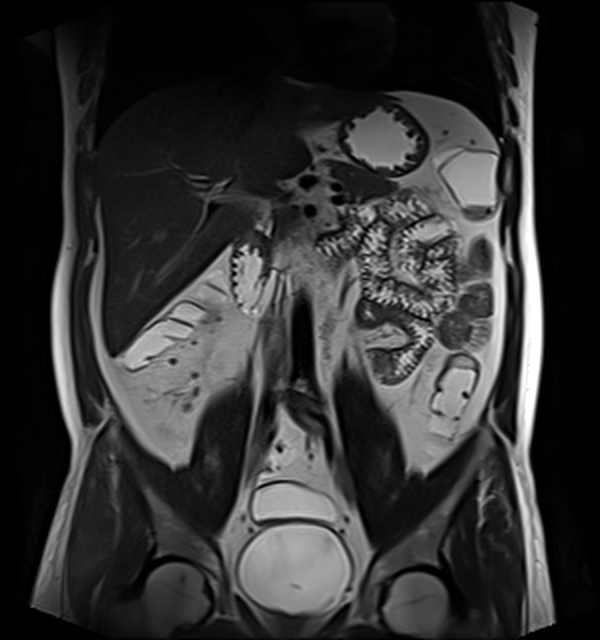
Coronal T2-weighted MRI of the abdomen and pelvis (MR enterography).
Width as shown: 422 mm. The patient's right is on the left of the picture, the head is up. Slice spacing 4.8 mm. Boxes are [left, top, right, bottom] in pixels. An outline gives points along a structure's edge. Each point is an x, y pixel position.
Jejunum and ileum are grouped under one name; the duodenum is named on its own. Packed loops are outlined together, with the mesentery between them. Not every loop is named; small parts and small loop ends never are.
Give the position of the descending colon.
Box [428, 352, 479, 443]; box [432, 146, 499, 221]; box [470, 234, 491, 267].
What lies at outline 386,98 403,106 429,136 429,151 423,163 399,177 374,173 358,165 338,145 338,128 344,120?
Stomach.
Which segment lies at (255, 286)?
Duodenum.
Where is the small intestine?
Outline 402,190 419,192 436,212 453,224 459,236 460,258 469,258 482,268 489,266 487,281 493,290 493,313 489,318 491,333 483,345 459,351 450,351 436,343 405,381 399,385 382,385 364,361 364,352 378,346 403,346 408,336 391,323 373,329 360,329 356,325 354,308 360,297 360,266 354,254 366,231 360,219 362,204 393,196, minus the area inside outline 390,250 395,250 399,254 399,269 407,272 415,280 415,283 400,281 392,275 394,268 390,259.
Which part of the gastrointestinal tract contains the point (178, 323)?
Ascending colon.
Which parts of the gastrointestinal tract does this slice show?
Seen on this image: the stomach on the patient's left, the duodenum on both sides of the midline, the small intestine on the patient's left, the ascending colon on the patient's right, the descending colon on the patient's left and the sigmoid colon.